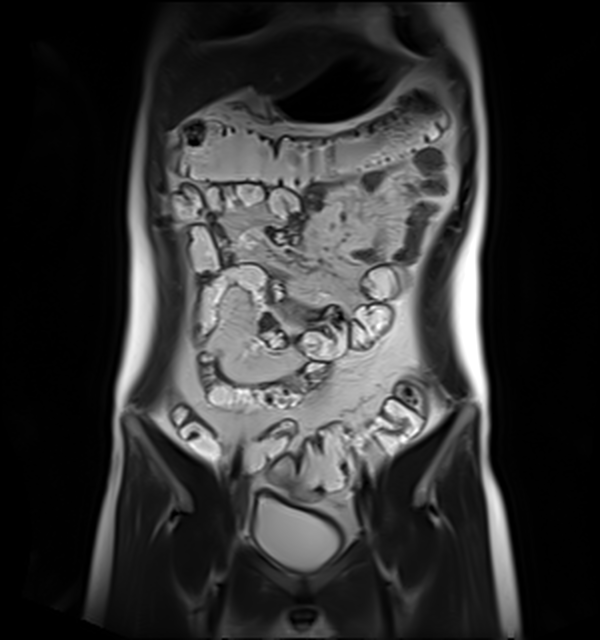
MR enterography, coronal T2-weighted HASTE.
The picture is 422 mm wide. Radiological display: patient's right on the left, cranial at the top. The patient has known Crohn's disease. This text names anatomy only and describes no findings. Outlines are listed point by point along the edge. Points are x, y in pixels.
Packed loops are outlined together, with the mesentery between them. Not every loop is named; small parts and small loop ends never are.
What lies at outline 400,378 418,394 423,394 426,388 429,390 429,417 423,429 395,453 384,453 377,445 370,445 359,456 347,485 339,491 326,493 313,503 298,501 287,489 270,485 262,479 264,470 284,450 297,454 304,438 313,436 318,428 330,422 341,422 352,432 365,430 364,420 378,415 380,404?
Sigmoid colon.
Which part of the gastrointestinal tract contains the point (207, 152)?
Transverse colon.
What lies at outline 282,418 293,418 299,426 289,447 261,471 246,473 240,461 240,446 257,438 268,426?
Small bowel.
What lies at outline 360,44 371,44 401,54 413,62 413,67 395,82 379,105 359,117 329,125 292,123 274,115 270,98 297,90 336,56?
Stomach.
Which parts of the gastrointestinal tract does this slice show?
Seen on this image: the stomach, the small bowel on both sides, the transverse colon on both sides and the sigmoid colon.